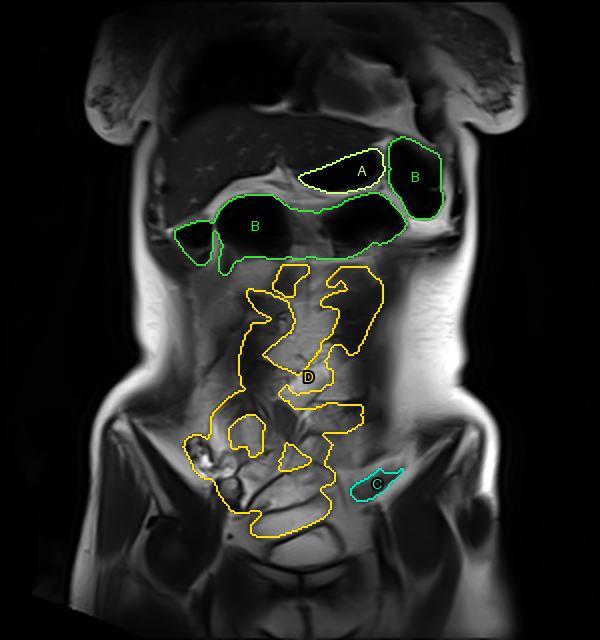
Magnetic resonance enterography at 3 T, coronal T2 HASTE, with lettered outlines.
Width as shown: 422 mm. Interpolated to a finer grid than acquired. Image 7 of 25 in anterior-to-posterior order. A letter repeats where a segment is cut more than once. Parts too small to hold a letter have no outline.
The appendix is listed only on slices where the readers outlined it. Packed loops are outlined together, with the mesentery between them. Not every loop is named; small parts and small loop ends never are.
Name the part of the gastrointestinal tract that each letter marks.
A: stomach
B: transverse colon
C: sigmoid colon
D: jejunum/ileum